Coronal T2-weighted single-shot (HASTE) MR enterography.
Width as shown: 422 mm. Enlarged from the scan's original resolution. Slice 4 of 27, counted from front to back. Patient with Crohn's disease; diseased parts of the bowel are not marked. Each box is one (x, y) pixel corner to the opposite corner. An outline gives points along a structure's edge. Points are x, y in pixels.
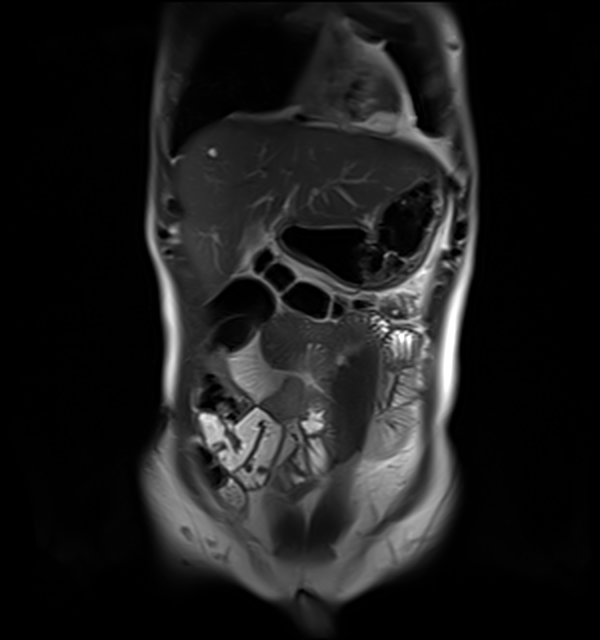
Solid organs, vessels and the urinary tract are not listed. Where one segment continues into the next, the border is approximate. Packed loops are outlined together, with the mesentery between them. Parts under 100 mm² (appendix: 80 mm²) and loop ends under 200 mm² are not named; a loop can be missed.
This slice shows the stomach, the small intestine on both sides and the transverse colon on both sides.
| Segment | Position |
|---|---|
| stomach | outline 436,172 443,176 447,211 435,232 431,253 407,281 389,291 354,291 340,285 333,277 286,257 278,247 276,230 278,224 286,220 301,220 306,224 355,220 365,224 371,232 384,202 416,178 433,176, excluding the area inside outline 288,230 295,230 295,231 293,233 290,233 286,237 286,232 |
| small intestine | outline 242,274 253,274 273,286 278,314 295,314 314,322 337,324 344,317 344,310 373,310 387,318 390,324 409,324 423,334 423,345 419,350 423,379 415,392 415,399 405,406 413,418 407,445 387,459 368,457 363,451 356,451 349,459 341,463 336,461 327,473 318,475 311,487 299,495 280,491 274,483 278,464 288,455 288,448 284,447 271,468 269,481 247,494 245,509 226,509 216,501 206,479 210,468 202,465 192,449 194,444 204,445 196,423 196,404 204,385 196,365 196,346 204,332 210,329 204,304 232,278, excluding the area inside outline 258,336 261,353 272,370 311,374 315,383 329,395 295,375 290,375 283,380 281,389 264,397 259,403 254,403 243,389 234,385 234,378 226,365 226,356 245,348, outline 334,354 345,356 345,359 347,361 345,363 338,363 336,365 336,356 and outline 386,370 388,372 391,372 391,379 393,380 393,383 391,384 391,389 389,390 387,397 386,397 386,386 388,385 388,376 386,375 |
| transverse colon | outline 262,248 269,248 278,262 289,266 296,280 319,286 332,300 343,296 349,305 335,319 331,315 314,319 290,309 282,303 280,292 252,269 252,256; outline 388,292 415,294 421,313 405,323 390,323 387,317 382,317 373,309 352,307 354,300 359,300 366,294 387,298 390,295 |